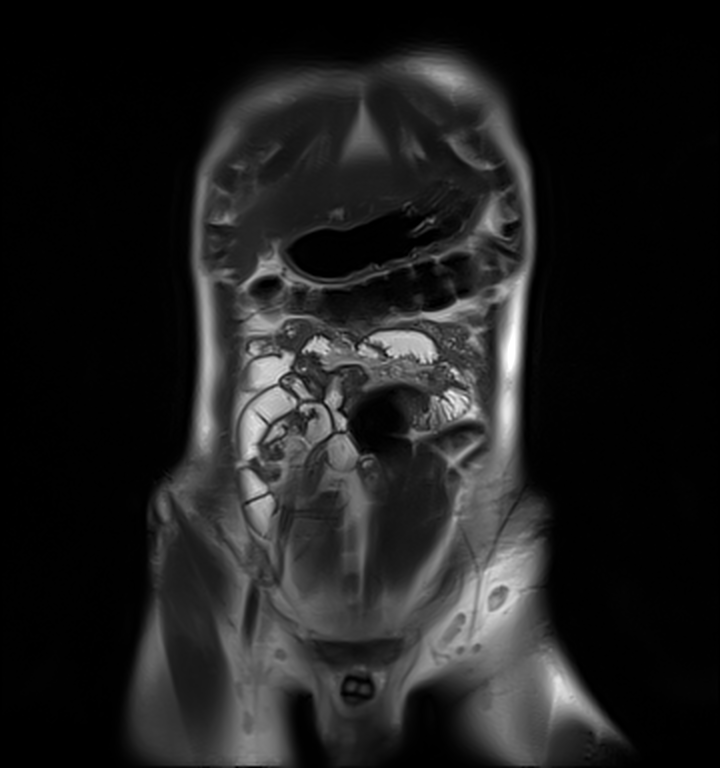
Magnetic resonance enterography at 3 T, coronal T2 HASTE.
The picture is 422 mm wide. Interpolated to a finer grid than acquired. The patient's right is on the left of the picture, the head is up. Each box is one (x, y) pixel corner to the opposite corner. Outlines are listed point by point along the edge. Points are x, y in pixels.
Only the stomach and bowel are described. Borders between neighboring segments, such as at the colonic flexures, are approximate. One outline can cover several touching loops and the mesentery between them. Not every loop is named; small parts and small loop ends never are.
The slice passes through the stomach on both sides, the small bowel on both sides, the transverse colon on both sides and the sigmoid colon.
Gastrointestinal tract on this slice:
- Stomach: outline 440,180 481,184 487,190 487,199 463,239 423,261 409,267 384,267 357,281 318,281 296,273 284,263 280,244 290,232 316,220 359,222 379,216
- Small bowel: outline 466,316 475,316 477,320 469,326 469,333 481,361 475,385 469,390 469,411 441,431 416,431 410,427 412,418 430,403 430,386 424,379 429,365 411,359 372,361 351,351 329,358 330,366 359,364 369,374 365,393 345,412 345,427 351,443 362,454 379,458 383,483 377,493 372,493 362,485 355,469 338,471 327,465 323,468 315,491 300,495 295,505 305,506 322,492 337,492 343,504 339,514 343,520 339,530 341,549 315,577 300,577 290,557 296,540 285,535 262,535 252,529 242,513 236,481 242,463 236,430 240,412 252,397 244,387 248,340 273,336 292,318 307,320 318,330 335,334 350,328 369,332 424,320 465,322
- Transverse colon: outline 452,252 471,256 477,270 477,287 469,297 439,311 394,315 371,327 338,327 311,315 262,313 248,303 248,286 264,274 277,274 286,288 294,284 335,286 377,276 390,268 439,260
- Sigmoid colon: outline 380,386 415,386 427,392 427,407 411,418 407,431 401,434 412,446 416,438 439,434 450,424 485,422 487,429 458,445 435,481 410,479 379,457 362,453 348,435 348,408